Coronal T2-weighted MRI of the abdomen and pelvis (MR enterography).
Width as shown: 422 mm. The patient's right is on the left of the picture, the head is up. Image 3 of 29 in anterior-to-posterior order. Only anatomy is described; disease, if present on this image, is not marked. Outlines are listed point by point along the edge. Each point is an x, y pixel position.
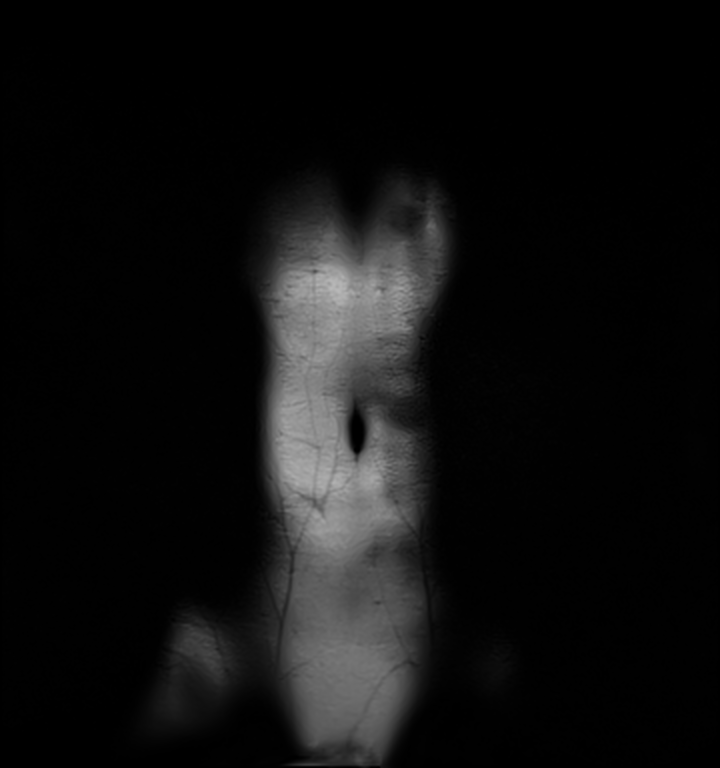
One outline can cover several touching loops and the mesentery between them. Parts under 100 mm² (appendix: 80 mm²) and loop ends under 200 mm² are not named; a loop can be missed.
No stomach, small bowel, colon or rectum is identified on this slice.